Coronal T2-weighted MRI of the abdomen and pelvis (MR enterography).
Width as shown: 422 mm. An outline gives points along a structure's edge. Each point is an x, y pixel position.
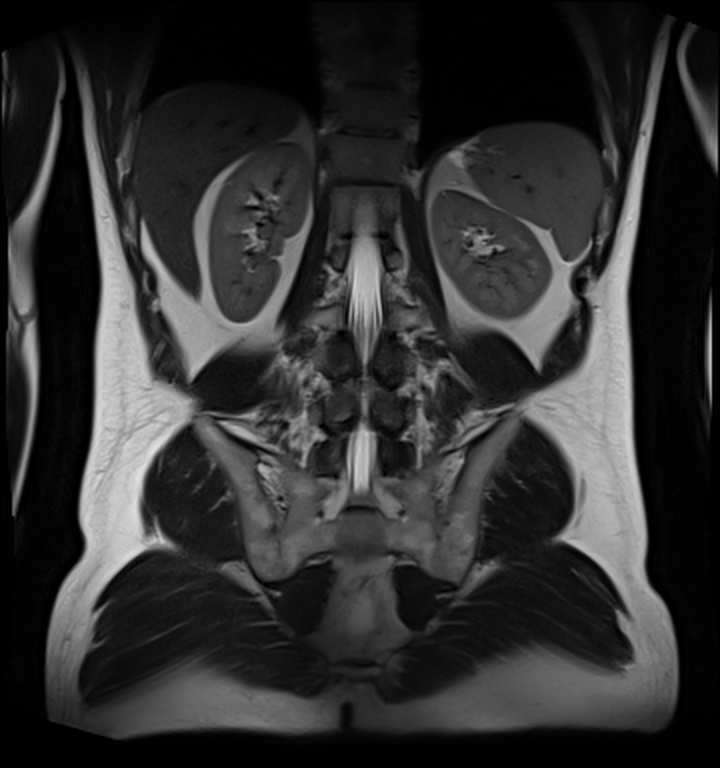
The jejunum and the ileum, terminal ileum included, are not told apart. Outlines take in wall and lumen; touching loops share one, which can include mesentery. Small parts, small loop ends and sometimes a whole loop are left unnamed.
The slice passes through the stomach to the left of the midline and the rectum.
The stomach is seen at outline 470,138 477,140 479,149 469,156 465,167 454,167 446,159 446,152.
The rectum lies at outline 360,598 369,598 375,608 375,625 367,633 352,631 348,625 348,614.